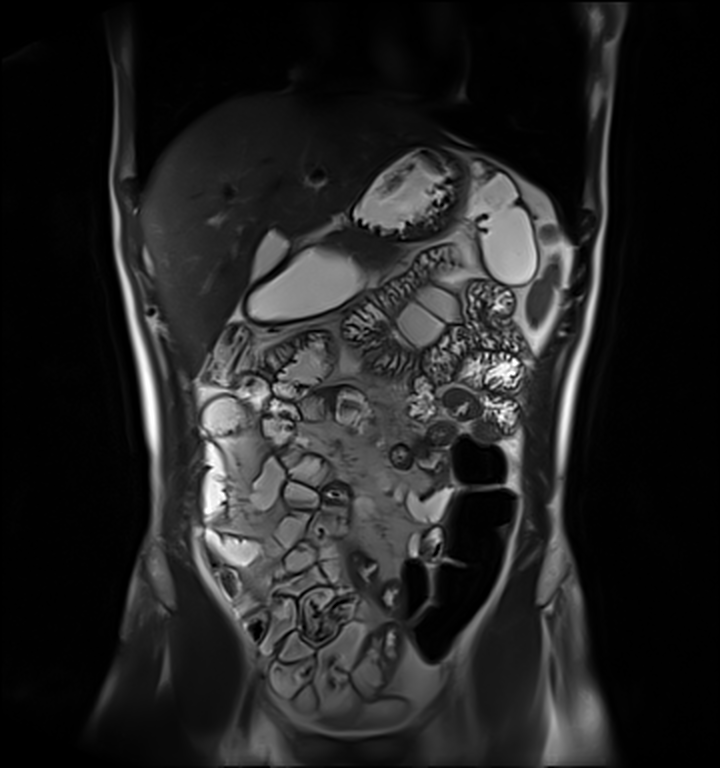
Magnetic resonance enterography at 3 T, coronal T2 HASTE.
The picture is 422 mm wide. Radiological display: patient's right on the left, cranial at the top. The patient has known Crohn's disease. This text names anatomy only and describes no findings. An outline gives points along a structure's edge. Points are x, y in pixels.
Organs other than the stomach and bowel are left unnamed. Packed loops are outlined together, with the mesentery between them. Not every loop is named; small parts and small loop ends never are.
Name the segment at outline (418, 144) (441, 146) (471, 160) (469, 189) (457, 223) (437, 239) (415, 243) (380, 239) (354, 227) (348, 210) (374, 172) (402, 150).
Stomach.
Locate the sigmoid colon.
Outline (406, 556) (417, 556) (427, 564) (431, 598) (413, 616) (409, 625) (402, 621) (400, 579) (400, 564).
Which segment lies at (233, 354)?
Transverse colon.
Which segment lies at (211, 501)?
Jejunum/ileum.
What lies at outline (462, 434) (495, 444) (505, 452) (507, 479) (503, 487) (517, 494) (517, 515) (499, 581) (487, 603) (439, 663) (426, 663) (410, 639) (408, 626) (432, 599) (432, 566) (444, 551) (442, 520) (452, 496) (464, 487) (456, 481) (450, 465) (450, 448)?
Descending colon.
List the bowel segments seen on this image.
This slice shows the stomach on both sides of the midline, the jejunum/ileum on both sides of the midline, the transverse colon on both sides of the midline, the descending colon to the left of the midline and the sigmoid colon to the left of the midline.